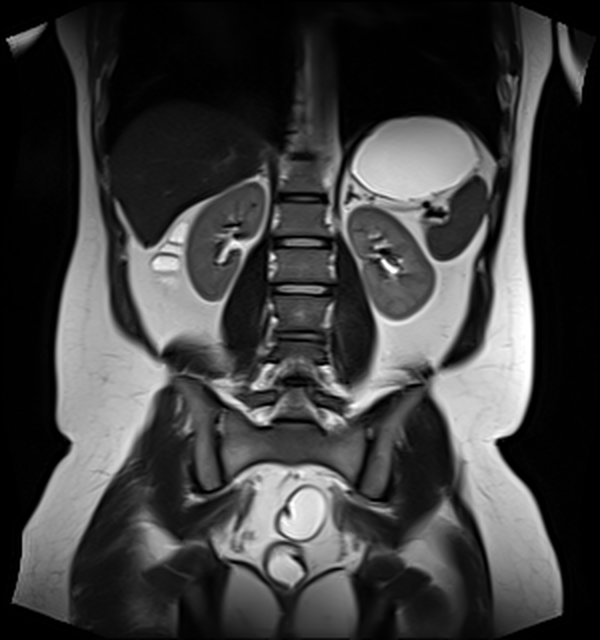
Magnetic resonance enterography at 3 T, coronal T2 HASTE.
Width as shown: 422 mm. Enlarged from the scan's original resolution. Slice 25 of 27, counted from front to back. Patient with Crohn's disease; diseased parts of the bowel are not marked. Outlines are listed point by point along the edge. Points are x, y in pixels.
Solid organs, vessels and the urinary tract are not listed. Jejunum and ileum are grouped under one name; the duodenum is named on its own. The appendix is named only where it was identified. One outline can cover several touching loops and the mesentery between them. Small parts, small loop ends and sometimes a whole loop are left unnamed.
Bowel segments:
- Stomach: outline 412,114 443,116 461,124 477,144 477,169 461,185 427,199 398,201 374,195 356,183 348,171 352,150 358,140 380,122
- Ascending colon: outline 178,220 187,224 181,265 173,274 171,283 164,283 160,274 150,267 150,260 168,239 172,226
- Sigmoid colon: outline 300,484 305,484 306,486 317,486 323,492 323,495 310,495 309,497 300,497 299,499 286,499 288,490 292,486 299,486
- Rectum: outline 324,494 327,509 323,527 313,539 299,544 309,568 307,581 299,591 286,593 268,583 262,571 264,550 272,542 286,539 274,529 276,512 286,500